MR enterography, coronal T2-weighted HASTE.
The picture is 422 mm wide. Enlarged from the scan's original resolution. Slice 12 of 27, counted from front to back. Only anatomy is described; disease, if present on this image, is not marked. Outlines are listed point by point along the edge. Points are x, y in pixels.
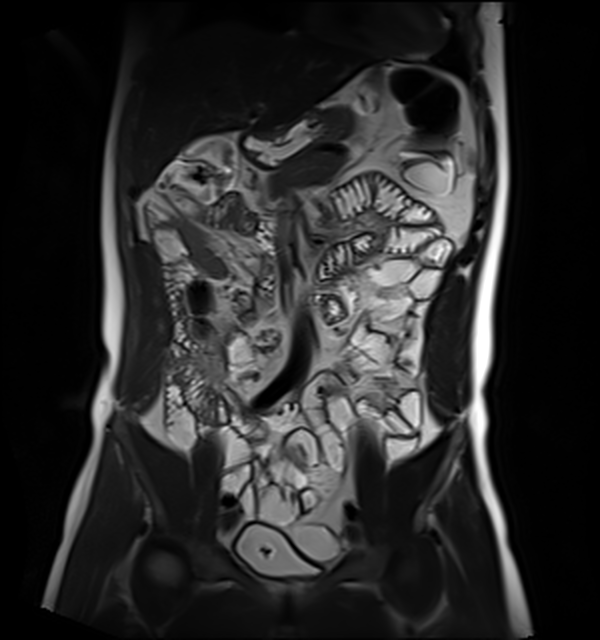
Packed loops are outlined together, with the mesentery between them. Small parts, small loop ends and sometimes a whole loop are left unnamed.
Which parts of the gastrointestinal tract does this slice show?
The slice passes through the stomach on both sides of the midline, the small intestine on both sides of the midline, the cecum to the right of the midline, the ascending colon to the right of the midline, the transverse colon on both sides of the midline, the descending colon to the left of the midline and the sigmoid colon.
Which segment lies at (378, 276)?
Small intestine.
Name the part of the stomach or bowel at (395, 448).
Descending colon.
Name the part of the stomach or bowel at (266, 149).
Stomach.
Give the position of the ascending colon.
Outline 190,282 207,282 213,290 213,307 205,317 217,332 217,351 206,353 190,339 186,323 188,312 182,305 182,292.
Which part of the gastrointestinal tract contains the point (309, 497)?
Sigmoid colon.